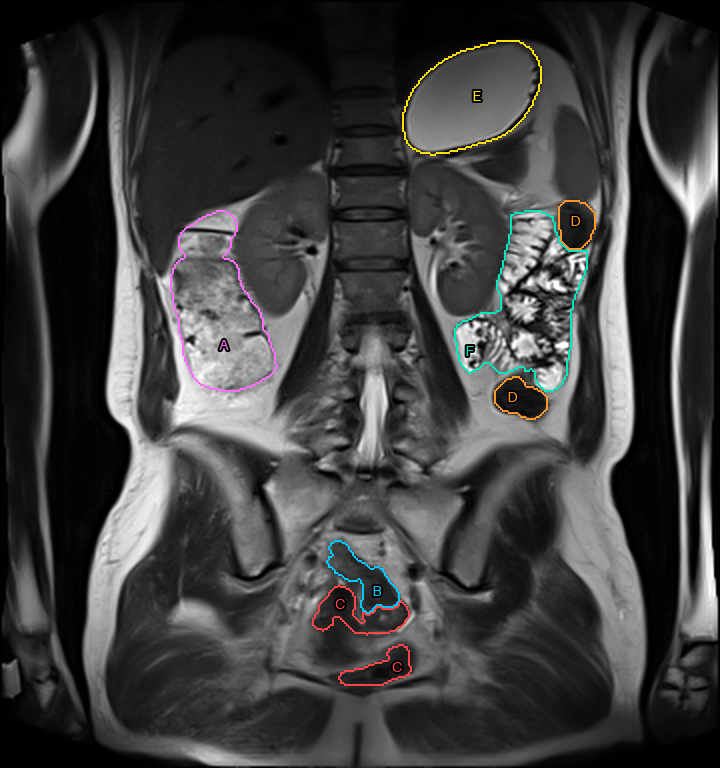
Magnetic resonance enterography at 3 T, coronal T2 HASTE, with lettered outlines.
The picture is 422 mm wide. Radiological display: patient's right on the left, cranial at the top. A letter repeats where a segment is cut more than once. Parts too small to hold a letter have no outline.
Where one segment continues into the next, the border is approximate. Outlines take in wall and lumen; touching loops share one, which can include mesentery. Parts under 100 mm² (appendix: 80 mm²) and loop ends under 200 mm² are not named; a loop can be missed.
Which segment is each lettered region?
A: ascending colon
B: sigmoid colon
C: rectum
D: descending colon
E: stomach
F: small intestine